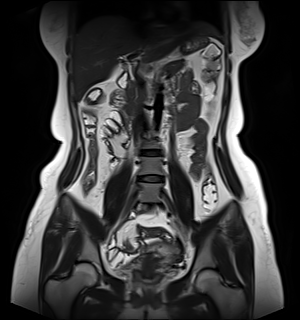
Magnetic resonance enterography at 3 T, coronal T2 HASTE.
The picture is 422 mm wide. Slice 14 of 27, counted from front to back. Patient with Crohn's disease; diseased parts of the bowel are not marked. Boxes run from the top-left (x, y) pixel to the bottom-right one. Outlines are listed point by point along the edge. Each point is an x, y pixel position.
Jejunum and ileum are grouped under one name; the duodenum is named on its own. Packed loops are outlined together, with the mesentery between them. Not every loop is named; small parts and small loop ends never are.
Seen on this image: the stomach on the left side, the duodenum on both sides, the small bowel on both sides, the ascending colon on the right side, the transverse colon on both sides, the descending colon on the left side and the sigmoid colon.
The stomach lies at box (180, 37) to (209, 55).
The duodenum lies in 3 separate regions: box (115, 71) to (128, 89); outline 121,110 124,111 125,114 132,123 132,131 130,136 126,132 126,121 120,112; box (166, 88) to (175, 103).
The small bowel appears in 5 parts: outline 112,109 115,110 120,116 123,122 123,128 120,130 119,134 115,134 112,138 108,139 114,152 113,155 116,156 119,159 119,162 116,165 114,170 111,171 109,161 114,156 109,154 103,147 100,139 100,133 102,130 102,126 107,124 105,120 110,116 109,112; outline 113,234 121,251 134,251 136,254 139,255 133,257 126,264 124,264 119,268 111,268 109,265 109,261 106,257 108,248 107,246; box (109, 89) to (126, 107); outline 127,136 130,138 129,145 127,147 129,149 128,155 126,154 126,150 125,149 126,147 122,146 120,144 120,143; outline 188,68 192,69 192,79 196,81 200,87 199,96 201,99 201,108 196,117 205,120 210,127 209,131 206,134 207,151 203,162 204,166 201,177 197,182 191,179 189,175 190,167 194,162 190,157 194,153 192,149 194,140 192,139 191,136 195,129 191,126 182,131 177,130 178,113 182,106 187,103 180,102 177,99 177,96 182,91 179,87 165,87 163,82 166,79 170,79 171,76 176,77 180,73 183,74.
The ascending colon lies at box (80, 108) to (98, 197).
Transverse colon, 2 separate parts: box (84, 87) to (105, 104); outline 211,42 215,43 222,50 222,52 215,59 215,70 218,73 215,80 217,83 215,96 208,102 205,102 203,98 203,89 207,83 202,79 201,74 208,67 208,60 204,56 201,56 200,53.
The descending colon appears in 4 parts: box (201, 57) to (206, 71); box (201, 163) to (216, 195); box (207, 101) to (215, 119); outline 218,57 221,58 221,70 219,73 216,70 217,67 217,60 216,59.
Sigmoid colon, 2 separate parts: box (135, 224) to (172, 242); box (201, 193) to (217, 215).